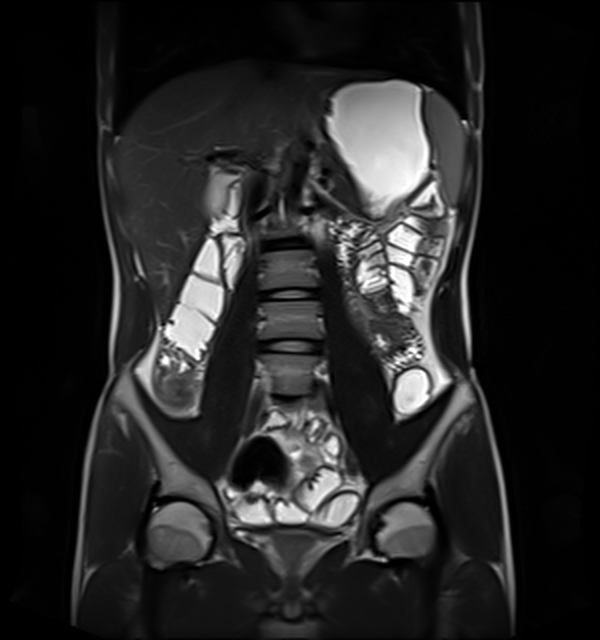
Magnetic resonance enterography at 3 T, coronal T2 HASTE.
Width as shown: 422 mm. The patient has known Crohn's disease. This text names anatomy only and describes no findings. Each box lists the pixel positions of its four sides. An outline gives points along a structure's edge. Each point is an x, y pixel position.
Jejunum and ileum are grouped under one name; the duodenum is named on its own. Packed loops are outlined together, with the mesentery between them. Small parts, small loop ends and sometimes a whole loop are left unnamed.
Seen on this image: the stomach on the patient's left, the duodenum on the patient's right, the jejunum/ileum on both sides of the midline, the cecum on the patient's right, the ascending colon on the patient's right, the transverse colon on the patient's left, the descending colon on the patient's left and the sigmoid colon on both sides of the midline.
Bowel segments:
- Stomach: box left=322, top=76, right=433, bottom=221
- Duodenum: outline (236, 170) (245, 172) (241, 225) (247, 240) (247, 251) (235, 287) (230, 291) (222, 281) (220, 254) (216, 242) (208, 235) (208, 220) (214, 210) (224, 203) (226, 188) (234, 179)
- Jejunum/ileum: outline (270, 410) (279, 410) (290, 416) (293, 414) (297, 416) (298, 424) (308, 414) (319, 416) (327, 426) (325, 433) (333, 432) (341, 440) (339, 467) (343, 474) (343, 483) (303, 523) (242, 523) (234, 515) (226, 497) (229, 484) (236, 492) (246, 494) (261, 492) (267, 486) (287, 498) (300, 479) (300, 468) (290, 457) (290, 452) (294, 450) (301, 450) (301, 455) (311, 462) (312, 470) (322, 463) (320, 442) (308, 443) (299, 427) (290, 425) (267, 433) (260, 429); outline (342, 220) (365, 222) (387, 244) (387, 293) (393, 298) (393, 307) (413, 320) (423, 338) (423, 357) (395, 375) (386, 373) (370, 345) (364, 300) (359, 295) (350, 295) (342, 283) (342, 272) (336, 265) (336, 228)
- Cecum: box left=152, top=352, right=193, bottom=409
- Ascending colon: outline (206, 238) (215, 242) (221, 281) (227, 288) (227, 301) (203, 361) (188, 371) (178, 369) (173, 355) (158, 351) (160, 326) (176, 303) (180, 288)
- Transverse colon: outline (430, 180) (435, 180) (431, 198) (435, 221) (407, 270) (415, 290) (413, 307) (407, 313) (400, 313) (394, 307) (394, 298) (388, 293) (390, 262) (386, 253) (386, 232) (410, 211) (410, 198)
- Descending colon: box left=392, top=366, right=433, bottom=403; outline (436, 182) (447, 210) (445, 249) (439, 269) (427, 286) (423, 299) (416, 299) (410, 268) (420, 253) (422, 242) (430, 233) (430, 228) (436, 225) (436, 212) (432, 209)
- Sigmoid colon: box left=226, top=436, right=293, bottom=493; box left=314, top=490, right=361, bottom=529; outline (392, 398) (394, 400) (397, 400) (398, 402) (409, 402) (410, 404) (423, 404) (423, 405) (415, 413) (410, 413) (409, 415) (400, 415) (392, 405)